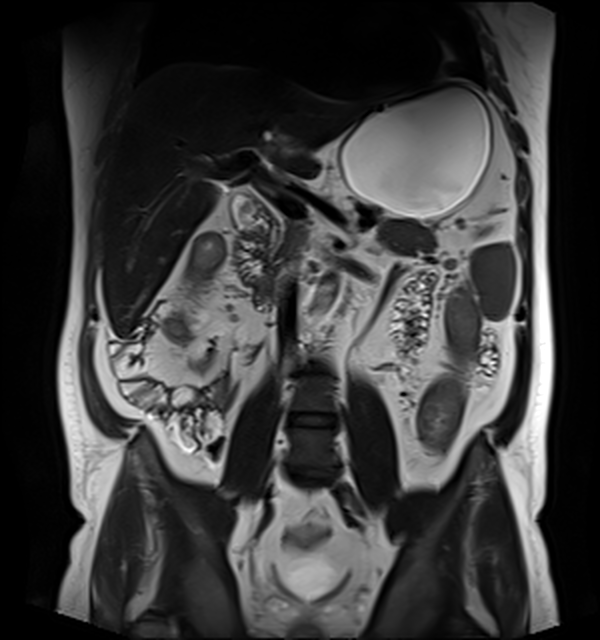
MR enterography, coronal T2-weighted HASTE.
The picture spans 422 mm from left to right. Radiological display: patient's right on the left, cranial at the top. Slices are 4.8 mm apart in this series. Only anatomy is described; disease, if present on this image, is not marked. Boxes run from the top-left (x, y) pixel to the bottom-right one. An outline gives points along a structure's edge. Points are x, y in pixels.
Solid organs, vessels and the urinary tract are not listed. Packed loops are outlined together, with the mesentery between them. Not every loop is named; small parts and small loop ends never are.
Seen on this image: the stomach on the patient's left, the duodenum on the patient's right, the small bowel on both sides of the midline, the ascending colon on the patient's right, the descending colon on the patient's left, the sigmoid colon and the rectum.
The stomach lies at box (338, 82) to (493, 219).
The duodenum occupies box (228, 192) to (277, 315).
The small bowel lies in 4 separate regions: outline 158,300 165,302 165,313 143,348 150,378 177,388 203,386 218,372 231,372 233,405 221,422 225,431 217,441 208,443 197,453 182,451 162,431 159,421 120,399 114,372 106,357 106,340 123,342 144,321 142,316 147,316; outline 208,340 217,340 219,345 209,360 207,373 202,377 190,369 190,362 192,360 201,362 206,357 206,342; box (388, 262) to (439, 357); box (474, 322) to (503, 385).
The ascending colon occupies outline 202,232 217,232 225,240 225,259 201,306 193,341 187,347 176,347 162,333 166,302 188,265 192,242.
Descending colon: outline 456,288 469,290 477,300 481,326 479,347 471,360 471,393 455,437 445,451 430,453 416,439 414,412 424,390 444,375 450,363 448,340 442,325 442,306 446,296.
The sigmoid colon occupies box (278, 508) to (333, 551).
The rectum lies at box (288, 624) to (321, 639).